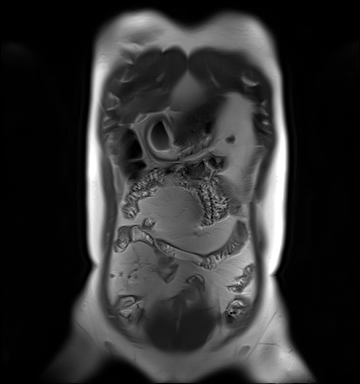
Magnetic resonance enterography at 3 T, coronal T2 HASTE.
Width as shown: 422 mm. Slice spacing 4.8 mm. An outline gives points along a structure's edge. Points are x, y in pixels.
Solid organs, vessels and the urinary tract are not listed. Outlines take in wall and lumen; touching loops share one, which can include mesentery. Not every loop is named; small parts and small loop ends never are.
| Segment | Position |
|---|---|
| stomach | outline 218,96 224,98 224,104 216,117 214,138 209,146 183,161 158,160 151,154 145,142 145,130 152,118 162,115 172,125 186,113 |
| small intestine | outline 148,217 155,221 154,225 150,229 146,230 153,238 165,240 186,252 201,255 206,255 220,248 230,237 237,221 244,223 247,236 238,253 223,260 211,269 203,268 189,260 178,261 175,266 176,270 172,275 171,280 166,282 158,270 161,255 157,253 152,246 143,241 132,241 121,252 115,252 113,249 114,241 117,237 117,231 121,226 130,226 135,224 140,226 143,220; outline 120,295 134,295 140,297 137,303 141,309 141,313 136,319 130,320 122,316 114,308; outline 154,168 159,168 165,174 169,173 165,177 165,183 155,195 139,201 139,211 135,217 132,219 124,217 121,209 123,199 130,191 133,183 143,178; outline 177,171 181,171 185,176 191,179 199,178 205,173 214,173 221,176 229,188 231,196 239,202 238,213 228,214 210,225 200,227 200,221 204,211 202,203 196,194 175,184 175,173 173,172; outline 196,274 199,274 203,277 204,289 198,294 188,296 184,293 187,287 186,280 188,277; outline 246,265 253,266 253,275 247,284 240,291 228,290 226,286 236,284 236,278 242,275 242,270; outline 241,297 244,297 247,300 246,312 240,318 233,321 227,321 226,311 229,303 232,300 |
| transverse colon | outline 127,129 132,129 136,133 143,151 142,159 146,164 145,170 148,171 143,177 134,182 129,181 122,171 120,141; outline 210,153 225,156 228,161 227,168 218,173 205,172 196,178 191,178 185,175 181,170 173,171 171,173 165,173 161,170 162,168 169,168 173,164 184,164 186,162 198,161 202,157 |